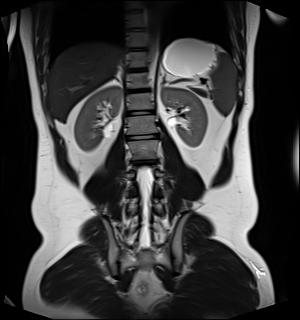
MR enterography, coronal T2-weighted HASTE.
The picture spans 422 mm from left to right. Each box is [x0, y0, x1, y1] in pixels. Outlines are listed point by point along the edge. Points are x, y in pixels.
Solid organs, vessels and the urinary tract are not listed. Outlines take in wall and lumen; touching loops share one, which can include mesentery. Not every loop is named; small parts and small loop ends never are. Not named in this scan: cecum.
The slice passes through the stomach on the patient's left and the rectum.
{"stomach": "box [161, 37, 217, 78]", "rectum": "box [137, 282, 147, 294]"}